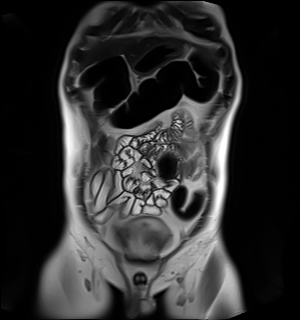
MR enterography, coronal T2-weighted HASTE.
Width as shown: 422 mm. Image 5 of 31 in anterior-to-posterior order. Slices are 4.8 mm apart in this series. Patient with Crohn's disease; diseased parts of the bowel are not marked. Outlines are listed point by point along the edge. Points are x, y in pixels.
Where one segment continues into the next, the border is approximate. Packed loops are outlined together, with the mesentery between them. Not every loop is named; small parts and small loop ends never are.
The slice passes through the stomach, the small intestine on both sides of the midline, the ascending colon on the patient's right, the transverse colon on both sides of the midline and the sigmoid colon.
{"stomach": "outline (173, 42) (187, 43) (190, 47) (188, 52) (183, 57) (166, 61) (151, 75) (140, 76) (133, 72) (132, 66) (152, 48)", "small intestine": "outline (181, 107) (186, 108) (192, 118) (195, 134) (194, 142) (196, 146) (194, 152) (189, 156) (189, 159) (192, 162) (197, 161) (195, 172) (198, 172) (200, 176) (195, 180) (182, 179) (166, 200) (165, 204) (161, 207) (159, 214) (131, 213) (122, 215) (121, 212) (123, 205) (117, 204) (114, 206) (115, 213) (112, 217) (100, 224) (96, 222) (91, 216) (92, 205) (89, 199) (90, 183) (93, 175) (100, 168) (112, 167) (109, 163) (112, 160) (113, 146) (117, 136) (121, 133) (139, 136) (152, 129) (158, 123) (162, 124) (163, 128) (167, 127) (171, 124) (170, 113), excluding the area inside outline (160, 152) (177, 153) (179, 156) (178, 172) (170, 180) (159, 177) (156, 169) (155, 163) and outline (134, 163) (138, 163) (145, 167) (144, 170) (141, 170) (139, 172) (141, 179) (144, 182) (149, 181) (153, 177) (154, 177) (156, 180) (154, 180) (151, 184) (143, 183) (140, 185) (140, 183) (137, 180) (137, 179) (134, 178) (132, 176) (136, 170) (136, 169) (132, 166); outline (103, 133) (107, 135) (109, 141) (109, 149) (107, 151) (104, 149) (103, 146) (101, 147) (99, 145) (100, 136)", "ascending colon": "outline (117, 55) (124, 58) (122, 62) (109, 71) (94, 87) (90, 87) (86, 90) (80, 87) (79, 78) (82, 71) (95, 65) (101, 60)", "transverse colon": "outline (193, 53) (200, 54) (220, 68) (216, 71) (219, 74) (218, 90) (207, 101) (194, 102) (185, 98) (180, 99) (173, 108) (158, 115) (150, 122) (130, 128) (113, 127) (107, 123) (107, 114) (97, 115) (93, 112) (93, 88) (109, 72) (121, 64) (124, 59) (129, 70) (129, 82) (132, 92) (141, 80) (153, 78) (160, 67) (166, 62) (178, 60) (186, 61) (187, 58)", "sigmoid colon": "outline (164, 152) (173, 153) (178, 157) (178, 172) (171, 179) (166, 180) (160, 176) (157, 167) (157, 159); outline (178, 185) (184, 185) (187, 187) (188, 190) (186, 193) (185, 202) (179, 208) (183, 211) (187, 208) (190, 203) (194, 191) (200, 190) (202, 192) (205, 192) (206, 194) (204, 196) (204, 200) (201, 207) (196, 215) (191, 219) (185, 220) (175, 216) (174, 211) (172, 209) (170, 198) (171, 194)"}